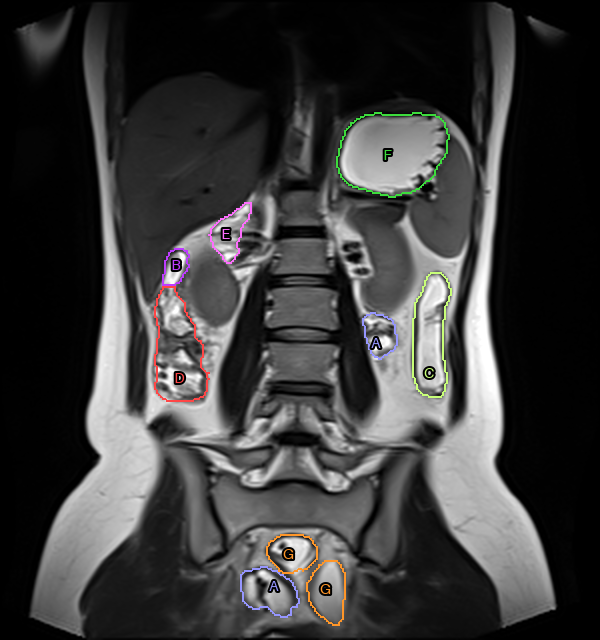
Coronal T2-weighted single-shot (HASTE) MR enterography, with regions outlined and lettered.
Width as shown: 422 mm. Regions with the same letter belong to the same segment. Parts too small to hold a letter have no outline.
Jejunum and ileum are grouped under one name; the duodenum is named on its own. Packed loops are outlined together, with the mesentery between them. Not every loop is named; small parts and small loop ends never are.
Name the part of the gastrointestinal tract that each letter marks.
A: small bowel
B: transverse colon
C: descending colon
D: ascending colon
E: duodenum
F: stomach
G: sigmoid colon